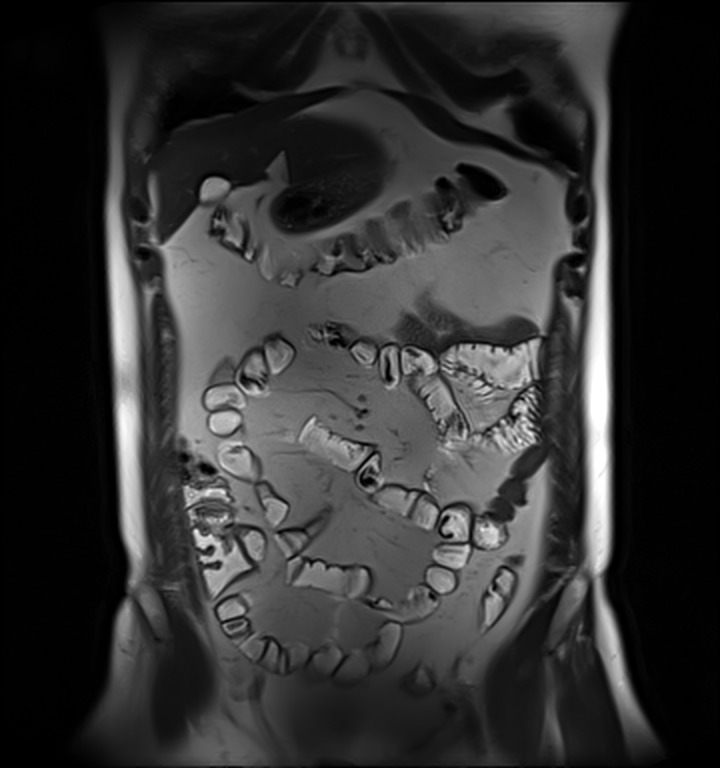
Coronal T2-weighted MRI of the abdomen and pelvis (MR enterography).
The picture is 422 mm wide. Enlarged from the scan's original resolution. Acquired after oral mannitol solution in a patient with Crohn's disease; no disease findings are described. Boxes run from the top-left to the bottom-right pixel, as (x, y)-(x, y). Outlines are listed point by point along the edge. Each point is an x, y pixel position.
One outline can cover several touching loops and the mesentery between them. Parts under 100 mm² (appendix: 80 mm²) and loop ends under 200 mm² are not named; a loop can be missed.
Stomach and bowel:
- Stomach: box (270, 168)-(385, 233)
- Small intestine: outline (420, 296) (429, 296) (474, 326) (489, 326) (510, 314) (527, 316) (539, 326) (545, 338) (541, 383) (547, 398) (547, 457) (527, 482) (527, 503) (517, 508) (509, 522) (507, 541) (491, 551) (471, 552) (467, 565) (459, 572) (455, 591) (444, 595) (429, 617) (405, 626) (397, 655) (385, 669) (372, 671) (351, 683) (310, 679) (301, 671) (287, 675) (266, 671) (246, 659) (222, 633) (214, 615) (214, 604) (220, 598) (232, 592) (247, 594) (251, 598) (249, 619) (253, 629) (273, 636) (284, 646) (303, 642) (315, 648) (335, 642) (344, 650) (355, 650) (374, 637) (386, 614) (361, 601) (286, 583) (284, 558) (272, 541) (272, 528) (264, 519) (252, 484) (230, 477) (218, 467) (218, 438) (206, 427) (200, 396) (220, 360) (237, 362) (268, 334) (281, 334) (295, 346) (295, 359) (267, 382) (267, 393) (247, 400) (241, 412) (243, 443) (261, 460) (263, 479) (289, 502) (284, 528) (303, 526) (325, 514) (323, 529) (303, 555) (330, 564) (363, 564) (373, 574) (373, 593) (397, 600) (422, 581) (430, 552) (440, 536) (372, 503) (351, 473) (306, 451) (296, 436) (310, 416) (317, 416) (336, 434) (375, 444) (381, 452) (381, 469) (388, 482) (419, 488) (429, 472) (431, 493) (438, 504) (467, 502) (478, 512) (488, 507) (498, 486) (508, 477) (515, 455) (495, 447) (473, 445) (444, 453) (430, 414) (405, 383) (386, 389) (375, 367) (362, 367) (343, 347) (314, 343) (306, 337) (310, 324) (337, 322) (349, 326) (356, 336) (395, 342) (396, 324) (406, 312) (418, 311) (416, 302), minus the area inside outline (454, 384) (484, 400) (496, 392) (513, 392) (513, 397) (495, 421) (474, 429) (456, 399); outline (234, 520) (238, 524) (257, 526) (265, 532) (267, 551) (259, 567) (246, 553) (240, 540) (232, 535) (228, 524)
- Cecum: outline (212, 516) (223, 516) (227, 520) (231, 535) (239, 540) (253, 560) (255, 569) (249, 575) (234, 579) (215, 599) (206, 599) (198, 579) (190, 528)
- Ascending colon: outline (176, 440) (183, 440) (183, 449) (194, 458) (211, 462) (217, 475) (227, 482) (231, 519) (212, 515) (193, 525) (188, 521) (178, 489)
- Transverse colon: outline (218, 206) (229, 206) (239, 212) (249, 224) (251, 239) (267, 244) (278, 262) (299, 266) (303, 270) (301, 281) (295, 287) (268, 281) (253, 263) (216, 243) (208, 235) (208, 222); outline (458, 162) (487, 168) (505, 182) (509, 193) (503, 199) (478, 205) (463, 220) (459, 231) (439, 241) (426, 241) (421, 251) (402, 253) (393, 263) (382, 263) (361, 273) (342, 271) (331, 277) (308, 269) (322, 240) (342, 232) (361, 232) (370, 218) (381, 218) (393, 234) (396, 226) (388, 217) (388, 210) (396, 202) (409, 200) (423, 212) (424, 196) (432, 189) (434, 180) (438, 176) (453, 178)
- Descending colon: outline (514, 554) (523, 556) (523, 563) (515, 568) (519, 576) (517, 591) (499, 621) (482, 633) (478, 629) (480, 596) (496, 568)
- Sigmoid colon: box (404, 666)-(433, 693)